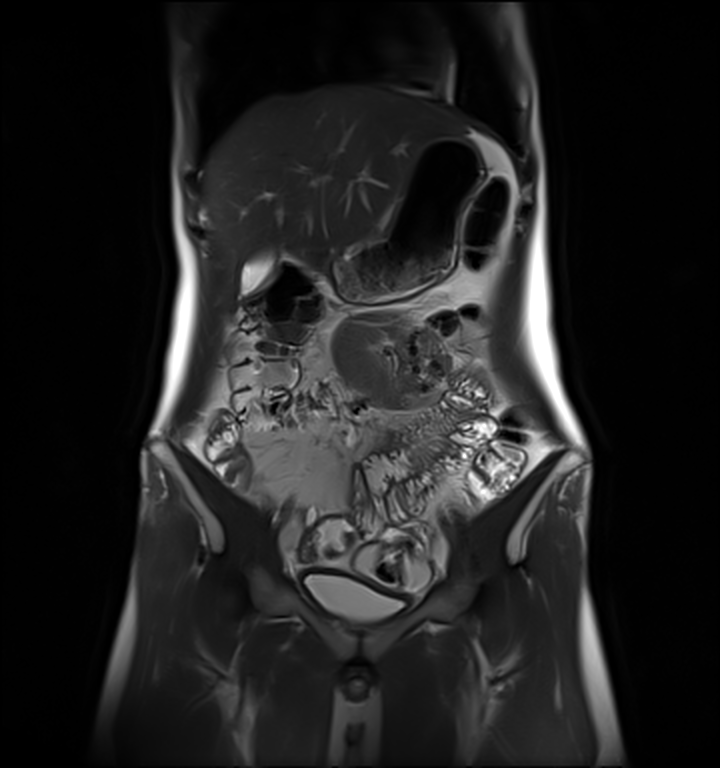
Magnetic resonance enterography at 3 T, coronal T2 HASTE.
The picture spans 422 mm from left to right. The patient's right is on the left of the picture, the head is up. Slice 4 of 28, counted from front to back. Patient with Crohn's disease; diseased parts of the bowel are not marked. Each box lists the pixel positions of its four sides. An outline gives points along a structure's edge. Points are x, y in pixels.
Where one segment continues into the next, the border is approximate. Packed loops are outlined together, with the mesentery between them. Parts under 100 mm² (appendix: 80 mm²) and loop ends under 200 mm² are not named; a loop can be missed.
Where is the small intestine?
Box left=202, top=404, right=253, bottom=491; outline (460, 354) (481, 366) (491, 386) (493, 405) (489, 411) (496, 418) (501, 416) (495, 435) (455, 471) (440, 471) (435, 476) (421, 517) (390, 527) (371, 541) (358, 541) (343, 569) (320, 569) (300, 563) (278, 539) (280, 524) (286, 517) (282, 510) (315, 506) (322, 514) (345, 512) (352, 466) (374, 450) (389, 448) (400, 432) (436, 405) (448, 387) (446, 380) (452, 377) (452, 366); outline (362, 310) (389, 310) (411, 322) (403, 328) (407, 341) (393, 344) (401, 352) (397, 381) (409, 386) (414, 396) (423, 398) (410, 401) (411, 407) (384, 409) (372, 403) (369, 397) (352, 389) (330, 363) (330, 334) (348, 316), excluding the area inside outline (380, 332) (385, 332) (389, 341) (393, 343) (389, 347) (382, 347) (381, 353) (370, 351) (368, 346) (371, 346) (374, 342) (382, 341).
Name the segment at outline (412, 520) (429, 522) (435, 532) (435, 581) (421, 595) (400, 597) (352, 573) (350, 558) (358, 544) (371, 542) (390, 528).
Sigmoid colon.
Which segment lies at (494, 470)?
Descending colon.
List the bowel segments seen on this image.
Seen on this image: the stomach, the small intestine on both sides of the midline, the transverse colon on both sides of the midline, the descending colon on the patient's left and the sigmoid colon.